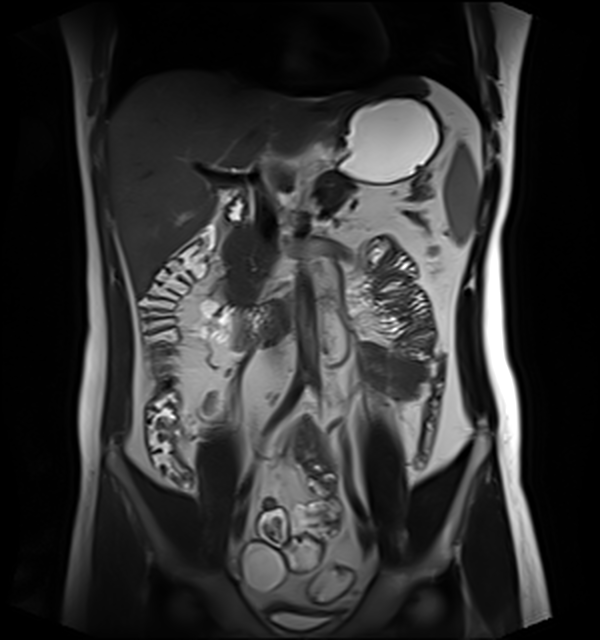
MR enterography, coronal T2-weighted HASTE.
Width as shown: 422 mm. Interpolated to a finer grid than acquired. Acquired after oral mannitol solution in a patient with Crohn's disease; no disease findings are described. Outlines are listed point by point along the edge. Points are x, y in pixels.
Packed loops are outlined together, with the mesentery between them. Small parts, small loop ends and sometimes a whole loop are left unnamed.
This slice shows the stomach on the patient's left, the duodenum, the small bowel on both sides of the midline, the cecum on the patient's right, the ascending colon on the patient's right, the descending colon on the patient's left and the sigmoid colon.
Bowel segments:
- Stomach: outline (384, 96) (417, 96) (427, 100) (443, 122) (443, 145) (431, 163) (413, 177) (391, 185) (366, 185) (338, 171) (336, 156) (342, 145) (340, 136) (348, 114) (356, 106)
- Duodenum: outline (220, 278) (227, 280) (231, 296) (231, 309) (216, 303) (210, 297); outline (238, 192) (247, 194) (249, 211) (239, 225) (226, 225) (222, 210) (226, 202); outline (268, 298) (277, 298) (287, 308) (289, 331) (267, 349) (260, 349) (259, 343) (241, 351) (234, 349) (236, 306) (259, 304)
- Small bowel: outline (176, 422) (179, 422) (183, 428) (183, 435) (177, 440) (177, 451) (179, 452) (181, 459) (195, 474) (195, 483) (193, 484) (193, 489) (191, 491) (184, 491) (175, 483) (172, 483) (169, 479) (160, 475) (165, 476) (170, 472) (175, 472) (180, 469) (180, 458) (176, 453) (176, 442) (166, 427) (170, 424) (175, 424); outline (206, 298) (211, 298) (224, 308) (235, 308) (235, 329) (231, 345) (202, 339) (198, 335) (200, 328) (208, 323) (206, 320) (210, 319) (209, 315) (202, 315) (200, 311) (200, 304); outline (210, 390) (217, 392) (217, 411) (211, 421) (202, 421) (198, 417) (198, 410) (206, 392); outline (302, 418) (309, 418) (317, 426) (325, 455) (337, 474) (337, 495) (343, 504) (341, 529) (335, 537) (327, 540) (325, 555) (313, 571) (290, 573) (283, 585) (271, 591) (256, 591) (246, 585) (238, 569) (238, 554) (250, 536) (256, 535) (254, 522) (262, 500) (271, 496) (291, 512) (296, 504) (316, 497) (308, 489) (306, 472) (294, 455) (296, 428); outline (378, 234) (393, 236) (415, 260) (419, 268) (417, 283) (431, 300) (437, 326) (433, 375) (423, 386) (421, 397) (405, 403) (368, 393) (362, 387) (356, 363) (356, 348) (364, 340) (390, 347) (390, 342) (376, 331) (376, 318) (370, 308) (348, 295) (352, 288) (364, 281) (364, 244)
- Cecum: outline (154, 422) (165, 424) (175, 442) (175, 453) (179, 458) (179, 469) (165, 475) (150, 465) (144, 445) (144, 426)
- Ascending colon: outline (210, 224) (219, 230) (217, 249) (209, 260) (207, 273) (181, 298) (181, 341) (175, 360) (175, 387) (181, 396) (179, 417) (169, 425) (161, 421) (144, 425) (144, 406) (156, 384) (142, 357) (136, 298) (148, 289) (164, 262)
- Descending colon: outline (400, 210) (425, 210) (429, 218) (431, 235) (428, 235) (423, 227) (420, 229) (419, 225) (414, 225) (409, 219) (404, 219); outline (430, 168) (435, 170) (435, 185) (439, 195) (431, 201) (410, 199) (408, 192) (414, 176); outline (438, 350) (445, 350) (449, 356) (445, 370) (445, 391) (433, 447) (424, 451) (418, 447) (422, 406) (430, 395) (430, 382) (436, 375) (434, 356)
- Sigmoid colon: outline (348, 564) (359, 571) (351, 589) (343, 597) (336, 599) (331, 605) (316, 605) (304, 597) (308, 580) (320, 570) (328, 566)